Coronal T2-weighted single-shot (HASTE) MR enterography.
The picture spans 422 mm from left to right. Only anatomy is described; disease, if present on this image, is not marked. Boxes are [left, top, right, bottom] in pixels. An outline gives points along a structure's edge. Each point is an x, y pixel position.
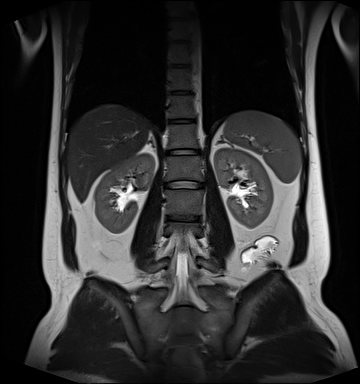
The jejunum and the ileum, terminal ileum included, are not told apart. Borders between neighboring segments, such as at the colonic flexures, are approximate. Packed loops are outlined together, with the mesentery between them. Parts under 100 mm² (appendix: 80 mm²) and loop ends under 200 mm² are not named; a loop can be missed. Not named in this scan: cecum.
The descending colon lies at box [240, 235, 278, 264].